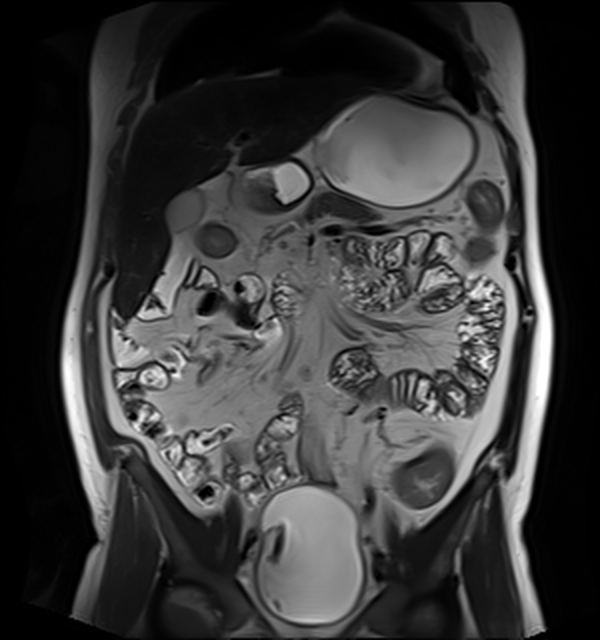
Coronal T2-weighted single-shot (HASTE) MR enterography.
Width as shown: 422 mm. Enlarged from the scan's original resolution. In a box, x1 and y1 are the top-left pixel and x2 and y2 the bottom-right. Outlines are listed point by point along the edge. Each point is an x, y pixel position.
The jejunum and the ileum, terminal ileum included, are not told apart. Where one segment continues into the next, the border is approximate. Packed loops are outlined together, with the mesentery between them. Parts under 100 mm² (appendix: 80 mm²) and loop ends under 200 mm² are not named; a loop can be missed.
This slice shows the stomach on both sides of the midline, the jejunum/ileum on both sides of the midline, the transverse colon on both sides of the midline, the descending colon on the patient's left and the sigmoid colon.
Stomach, 2 separate parts: box x1=242 y1=158 x2=315 y2=213; box x1=314 y1=92 x2=479 y2=209.
The jejunum/ileum lies in 4 separate regions: outline 112,304 123,320 123,333 147,346 151,352 149,357 154,360 162,355 168,344 177,344 186,338 197,342 191,354 193,357 183,370 183,377 161,391 146,391 145,399 161,412 163,423 180,438 190,430 217,428 224,422 231,422 233,431 223,443 243,442 249,448 251,459 241,462 244,472 260,473 254,459 254,444 268,420 280,413 280,400 286,394 297,392 303,400 301,423 297,433 281,442 281,449 288,460 295,460 303,481 274,489 257,507 250,507 244,496 233,489 213,507 196,503 192,494 176,479 170,466 162,461 158,446 136,431 122,411 112,385 114,366 108,353, minus the area inside outline 220,444 223,445 221,446 221,477 218,479 210,475 210,462 206,454; outline 172,254 188,260 197,258 200,268 209,268 217,276 219,291 234,304 236,296 232,286 240,274 257,274 269,290 276,274 289,272 291,281 299,290 299,301 295,315 285,322 283,337 275,343 260,345 249,329 230,319 223,307 211,315 198,315 196,306 204,290 193,287 179,290 173,313 167,319 136,319 134,314 138,306; box x1=198 y1=354 x2=215 y2=381; outline 414,230 447,232 457,248 449,265 462,276 485,274 503,290 505,323 499,340 499,361 487,388 485,403 473,417 434,419 409,407 388,407 380,411 384,405 381,401 358,399 328,383 332,358 350,346 365,346 384,378 404,368 415,368 430,376 436,370 456,371 460,357 456,324 464,313 461,303 443,313 424,313 418,307 420,296 412,293 393,311 356,315 342,301 338,276 344,263 342,244 348,236 389,240, minus the area inside outline 410,266 417,266 419,268 417,279 413,285 406,277 406,268 409,268 and outline 368,268 377,268 378,270 381,270 381,275 378,275 377,277 366,275 366,270.
The transverse colon appears in 2 parts: box x1=194 y1=224 x2=237 y2=259; box x1=464 y1=180 x2=499 y2=209.
The descending colon appears in 2 parts: outline 440,444 445,444 451,450 455,466 455,475 447,485 442,485 432,475 428,464 422,459 422,454 430,446; outline 500,190 505,204 505,215 497,231 491,236 495,253 485,267 474,269 462,257 466,242 480,233 478,222 470,208 481,210 489,206 498,199.
The sigmoid colon appears in 2 parts: outline 308,418 311,418 323,436 325,455 337,474 337,487 322,485 319,481 306,481 300,473 300,462 296,459 296,436; outline 426,448 421,459 427,464 431,475 442,486 453,481 447,493 437,503 425,509 410,509 392,493 390,480 402,460 413,458.